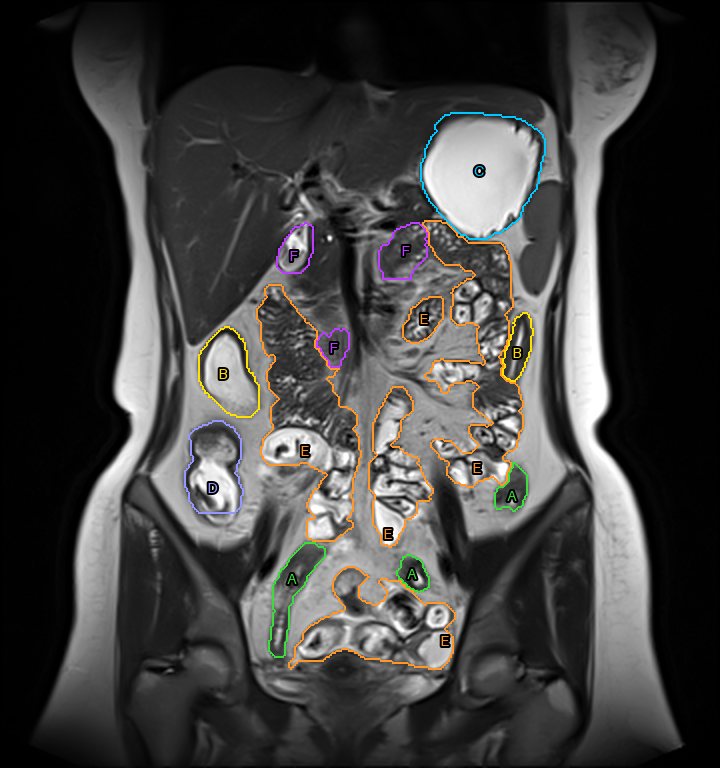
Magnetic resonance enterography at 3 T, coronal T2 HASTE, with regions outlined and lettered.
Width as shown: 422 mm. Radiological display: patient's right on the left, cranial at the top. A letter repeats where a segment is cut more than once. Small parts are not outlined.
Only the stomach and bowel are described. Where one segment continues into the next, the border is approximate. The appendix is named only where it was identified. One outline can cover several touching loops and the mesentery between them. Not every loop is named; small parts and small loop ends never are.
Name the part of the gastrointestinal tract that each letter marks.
A: sigmoid colon
B: transverse colon
C: stomach
D: ascending colon
E: small intestine (jejunum and ileum)
F: duodenum